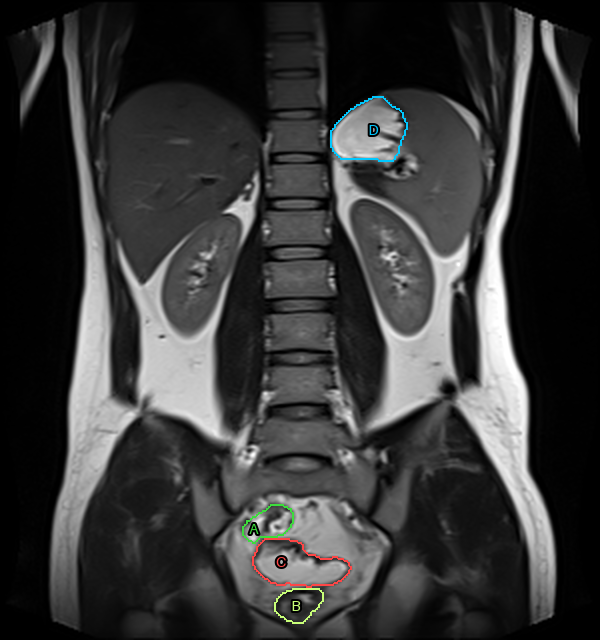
Bowel MRI (enterography), T2-weighted, coronal plane, with regions outlined and lettered.
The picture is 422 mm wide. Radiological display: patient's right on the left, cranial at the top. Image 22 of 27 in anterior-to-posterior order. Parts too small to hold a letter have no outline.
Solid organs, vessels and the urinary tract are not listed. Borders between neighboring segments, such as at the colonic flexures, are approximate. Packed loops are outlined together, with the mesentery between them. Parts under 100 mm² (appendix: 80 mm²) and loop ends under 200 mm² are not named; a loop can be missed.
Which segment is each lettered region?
A: small intestine
B: rectum
C: sigmoid colon
D: stomach